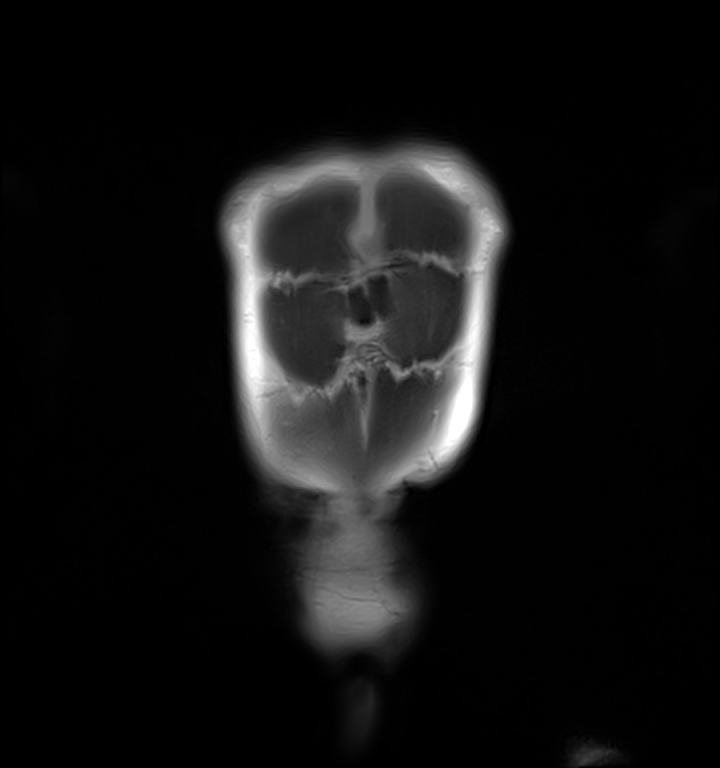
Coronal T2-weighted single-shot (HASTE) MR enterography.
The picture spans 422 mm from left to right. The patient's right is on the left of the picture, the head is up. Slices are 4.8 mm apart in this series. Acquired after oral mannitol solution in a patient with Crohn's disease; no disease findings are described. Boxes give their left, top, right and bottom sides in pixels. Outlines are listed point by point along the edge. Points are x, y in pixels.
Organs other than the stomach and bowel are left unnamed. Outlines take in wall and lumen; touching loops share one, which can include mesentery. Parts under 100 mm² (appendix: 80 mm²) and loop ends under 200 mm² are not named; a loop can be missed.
This slice shows the transverse colon.
Stomach and bowel:
- Transverse colon: box left=350, top=276, right=385, bottom=325